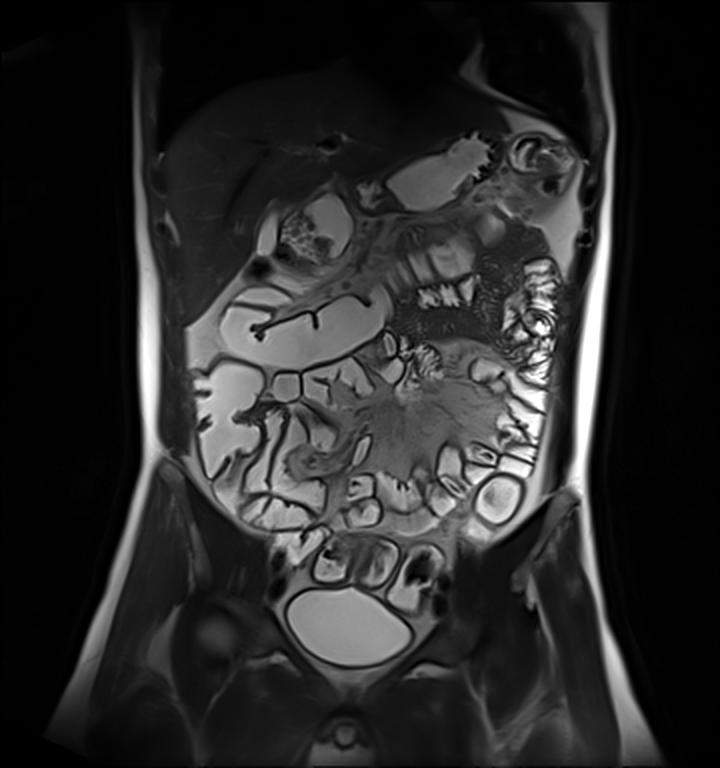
Coronal T2-weighted single-shot (HASTE) MR enterography.
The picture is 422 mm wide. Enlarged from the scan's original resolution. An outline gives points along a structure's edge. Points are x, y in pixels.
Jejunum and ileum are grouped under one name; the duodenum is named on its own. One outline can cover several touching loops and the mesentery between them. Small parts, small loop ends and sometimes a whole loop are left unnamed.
This slice shows the stomach, the small intestine (jejunum and ileum) on both sides of the midline, the cecum on the patient's right, the ascending colon on the patient's right, the transverse colon on both sides of the midline, the descending colon on the patient's left and the sigmoid colon.
Stomach and bowel:
- Stomach: outline 474,126 501,132 507,140 507,157 493,177 476,185 465,197 433,213 362,215 354,209 346,193 352,182 379,178 420,154 441,150 462,130
- Small intestine (jejunum and ileum): outline 516,222 543,232 563,276 549,409 533,473 527,479 505,471 488,475 437,529 425,535 400,537 384,519 375,527 330,535 301,567 286,565 282,554 272,547 270,536 230,515 216,501 210,487 229,482 240,462 247,462 262,447 264,430 257,419 246,414 266,391 270,376 276,372 305,372 363,348 386,327 400,288 453,282 467,276 476,267 478,254 501,242, minus the area inside outline 456,338 475,340 497,356 474,357 467,366 467,377 503,402 501,411 493,418 491,437 465,445 448,439 437,448 433,465 420,459 409,468 407,477 400,479 385,469 358,469 368,459 374,443 374,436 362,429 349,442 349,451 337,468 345,474 343,505 324,519 330,493 328,480 323,475 294,477 288,458 302,446 309,446 320,456 336,453 338,428 324,415 324,410 332,405 332,386 341,384 354,396 367,398 374,393 376,380 381,380 391,388 395,401 405,404 424,382 437,382 444,377 444,360 434,342; outline 454,214 463,220 457,231 410,249 399,257 388,249 392,243 390,228 396,218 433,222
- Cecum: outline 242,416 257,420 263,430 263,443 253,455 239,462 229,481 212,483 202,475 196,457 196,442 225,432
- Ascending colon: outline 218,354 261,368 267,376 265,389 253,409 230,423 225,431 196,441 188,372 207,366
- Transverse colon: outline 330,186 345,190 357,216 355,235 343,259 320,265 315,270 315,285 279,317 302,310 315,312 344,294 363,296 372,286 385,284 393,302 385,327 353,353 305,371 268,373 253,363 218,353 216,318 244,285 248,262 254,256 270,255 276,245 276,222 284,210; outline 500,202 517,202 523,210 523,219 514,221 501,241 480,247 469,273 457,279 429,283 398,281 396,260 400,256 458,230 471,228 482,208; outline 526,132 543,132 555,138 549,144 537,175 529,179 512,171 508,163 512,140
- Descending colon: outline 496,472 521,478 525,482 525,499 519,511 492,533 470,519 470,504 476,488; outline 554,140 565,142 573,150 577,171 569,189 557,201 538,209 528,189 528,180 538,175
- Sigmoid colon: outline 336,534 387,536 404,548 416,540 439,544 447,554 447,569 427,598 421,615 408,617 390,607 384,599 385,585 364,589 353,581 335,587 314,583 308,575 310,560 324,540